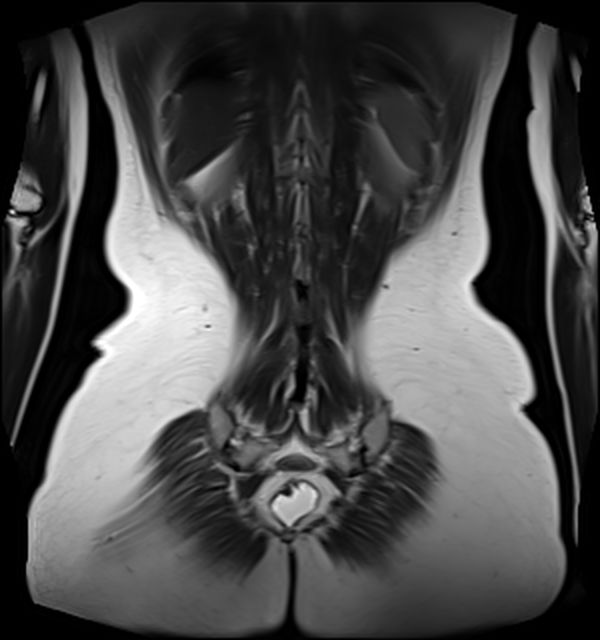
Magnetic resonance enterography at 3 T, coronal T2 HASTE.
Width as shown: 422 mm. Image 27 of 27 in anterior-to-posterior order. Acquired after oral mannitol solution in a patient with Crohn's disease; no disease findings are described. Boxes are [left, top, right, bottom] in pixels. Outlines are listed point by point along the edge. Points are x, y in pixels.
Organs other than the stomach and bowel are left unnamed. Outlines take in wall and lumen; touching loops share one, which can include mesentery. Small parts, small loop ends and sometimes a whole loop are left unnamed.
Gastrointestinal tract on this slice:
- Rectum: box [268, 480, 319, 529]